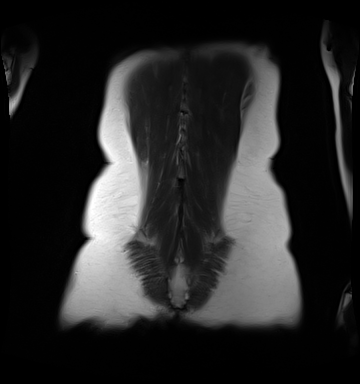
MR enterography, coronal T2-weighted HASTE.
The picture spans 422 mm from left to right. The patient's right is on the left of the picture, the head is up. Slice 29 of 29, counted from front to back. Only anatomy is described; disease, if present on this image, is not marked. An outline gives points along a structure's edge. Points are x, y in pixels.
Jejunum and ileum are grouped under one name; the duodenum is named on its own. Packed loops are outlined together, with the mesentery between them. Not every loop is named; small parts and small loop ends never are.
No stomach, small bowel, colon or rectum is identified on this slice.